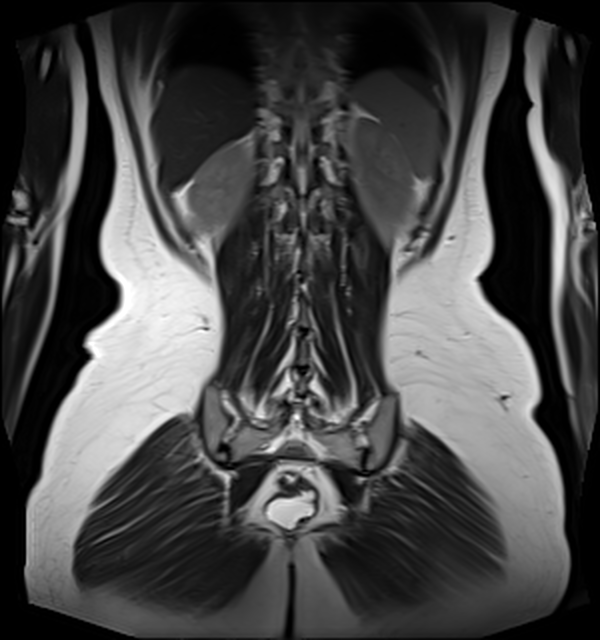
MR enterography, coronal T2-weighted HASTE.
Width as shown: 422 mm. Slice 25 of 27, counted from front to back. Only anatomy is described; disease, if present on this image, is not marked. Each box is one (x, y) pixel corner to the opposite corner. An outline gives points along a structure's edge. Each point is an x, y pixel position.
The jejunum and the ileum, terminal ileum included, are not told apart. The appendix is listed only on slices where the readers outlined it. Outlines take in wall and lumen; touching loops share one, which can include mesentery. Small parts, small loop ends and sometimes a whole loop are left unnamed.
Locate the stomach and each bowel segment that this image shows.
The slice passes through the sigmoid colon and the rectum.
The sigmoid colon occupies box (278, 470) to (299, 491).
The rectum lies at box (264, 474) to (319, 531).